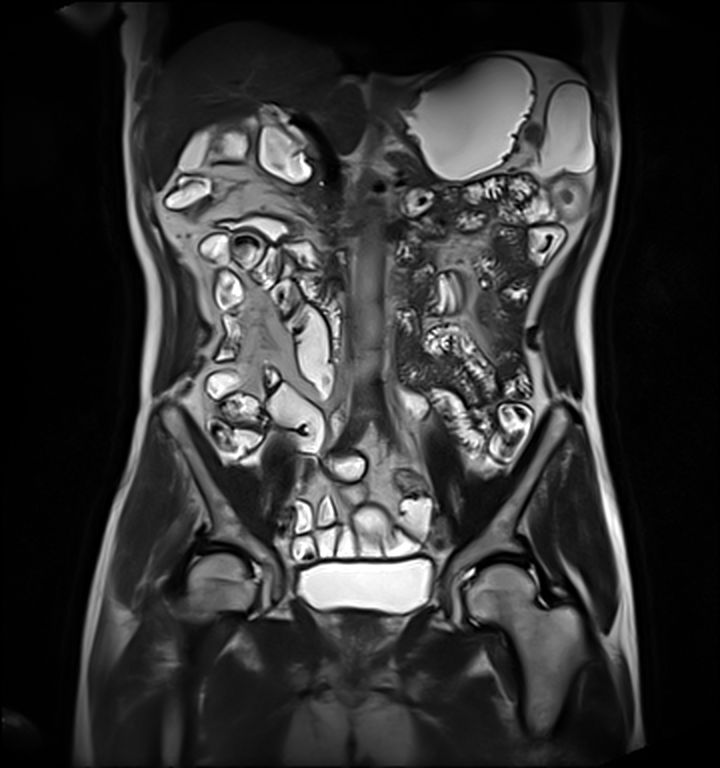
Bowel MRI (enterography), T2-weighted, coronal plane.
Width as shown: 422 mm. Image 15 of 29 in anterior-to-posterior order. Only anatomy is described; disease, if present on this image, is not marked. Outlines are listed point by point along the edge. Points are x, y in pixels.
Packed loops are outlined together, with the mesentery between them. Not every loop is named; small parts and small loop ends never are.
Seen on this image: the stomach on both sides, the duodenum on both sides, the small intestine (jejunum and ileum) on both sides, the transverse colon on both sides, the descending colon on the left side and the sigmoid colon.
Stomach, 2 separate parts: outline (226, 124) (243, 124) (253, 130) (255, 149) (243, 165) (222, 167) (212, 161) (210, 150) (214, 132); outline (492, 52) (521, 58) (535, 74) (537, 99) (521, 128) (517, 151) (495, 171) (471, 181) (440, 181) (400, 137) (400, 112) (430, 80).
Duodenum, 3 separate parts: outline (272, 120) (305, 142) (305, 151) (315, 168) (311, 181) (295, 187) (286, 185) (258, 167) (256, 134) (260, 124); outline (338, 248) (347, 252) (347, 275) (341, 291) (332, 289) (324, 275) (324, 254); outline (410, 186) (431, 188) (435, 192) (435, 201) (413, 220) (417, 228) (417, 237) (413, 240) (417, 244) (417, 263) (400, 275) (396, 273) (394, 248) (400, 239) (398, 228) (406, 221) (400, 215) (400, 208) (404, 205) (402, 196).
The small intestine (jejunum and ileum) lies in 3 separate regions: outline (252, 212) (293, 220) (299, 224) (299, 233) (319, 250) (323, 285) (329, 297) (341, 306) (335, 385) (329, 399) (318, 399) (314, 388) (298, 373) (292, 336) (280, 323) (272, 300) (239, 267) (235, 271) (245, 286) (239, 314) (241, 347) (235, 361) (223, 367) (237, 370) (246, 392) (261, 394) (262, 368) (271, 364) (298, 392) (315, 400) (326, 416) (339, 412) (343, 416) (339, 433) (327, 438) (315, 459) (306, 459) (281, 433) (274, 433) (265, 440) (257, 465) (240, 465) (226, 459) (206, 431) (206, 418) (212, 413) (214, 402) (204, 393) (204, 378) (222, 367) (212, 359) (222, 326) (220, 310) (212, 299) (214, 264) (206, 261) (196, 246) (206, 234) (215, 232) (222, 220); outline (398, 468) (413, 470) (435, 504) (431, 533) (417, 553) (403, 559) (322, 559) (313, 563) (296, 563) (290, 557) (290, 506) (296, 498) (307, 500) (315, 508) (322, 496) (329, 496) (340, 522) (349, 524) (360, 538) (381, 542) (394, 527) (402, 499) (394, 485); outline (508, 170) (529, 172) (549, 192) (567, 228) (567, 241) (543, 270) (523, 324) (521, 341) (533, 393) (525, 401) (506, 399) (493, 408) (495, 427) (485, 442) (483, 457) (468, 459) (452, 430) (432, 413) (434, 404) (419, 391) (416, 393) (409, 383) (400, 385) (398, 381) (394, 367) (396, 310) (404, 301) (404, 280) (398, 274) (405, 274) (418, 263) (422, 239) (418, 216) (434, 205) (434, 190), minus the area inside outline (484, 230) (489, 230) (489, 245) (475, 262) (479, 291) (473, 302) (473, 315) (479, 328) (478, 339) (459, 323) (450, 321) (466, 305) (464, 276) (457, 269) (438, 269) (426, 244) (441, 242) (454, 232) (471, 236).
The transverse colon lies in 2 separate regions: outline (184, 172) (201, 172) (215, 182) (217, 199) (197, 223) (190, 223) (179, 211) (170, 211) (162, 203) (176, 176); outline (562, 80) (579, 80) (593, 94) (597, 163) (585, 175) (558, 171) (544, 185) (526, 169) (526, 162) (536, 155) (542, 139) (546, 98).
The descending colon lies in 2 separate regions: outline (506, 400) (527, 402) (533, 408) (533, 421) (525, 439) (511, 455) (498, 455) (488, 447) (488, 440) (496, 429) (494, 408); outline (558, 172) (581, 174) (579, 183) (583, 197) (579, 213) (573, 219) (562, 215) (546, 187) (546, 182).
The sigmoid colon lies in 2 separate regions: outline (336, 448) (355, 448) (367, 456) (367, 475) (363, 480) (367, 499) (385, 506) (393, 518) (391, 531) (381, 541) (370, 541) (352, 531) (348, 521) (350, 508) (340, 499) (336, 482) (322, 471) (322, 458); outline (402, 384) (409, 384) (416, 394) (419, 392) (433, 404) (429, 417) (410, 419) (402, 411) (394, 399) (394, 392).